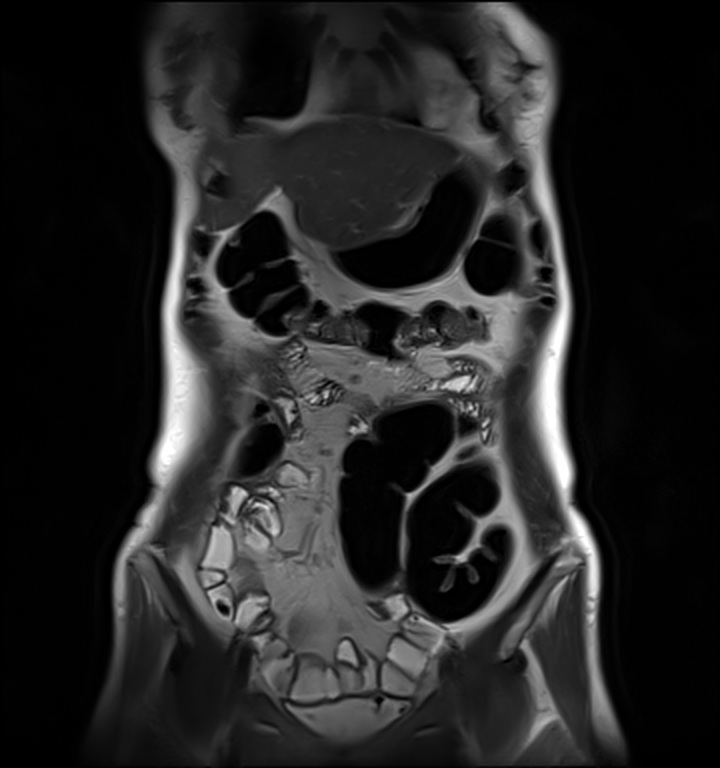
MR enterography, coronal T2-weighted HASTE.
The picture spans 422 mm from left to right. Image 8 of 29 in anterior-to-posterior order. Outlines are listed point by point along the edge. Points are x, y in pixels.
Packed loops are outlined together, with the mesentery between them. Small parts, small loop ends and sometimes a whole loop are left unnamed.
The slice passes through the stomach, the small intestine on both sides, the transverse colon on both sides and the sigmoid colon.
The stomach is seen at outline (458, 166) (469, 168) (483, 184) (485, 205) (471, 235) (457, 252) (453, 269) (443, 279) (425, 287) (388, 293) (368, 289) (336, 267) (332, 252) (387, 236) (409, 224) (426, 201) (432, 184).
The small intestine appears in 3 parts: outline (296, 328) (303, 328) (307, 338) (307, 357) (313, 371) (341, 384) (347, 397) (327, 407) (299, 406) (303, 437) (286, 441) (277, 459) (291, 460) (306, 470) (319, 472) (319, 481) (307, 489) (283, 490) (279, 500) (283, 531) (269, 551) (250, 553) (242, 545) (239, 525) (233, 530) (237, 549) (240, 556) (251, 560) (271, 598) (275, 631) (298, 654) (313, 654) (324, 662) (332, 661) (336, 642) (344, 636) (349, 636) (360, 650) (376, 658) (384, 657) (386, 644) (398, 626) (393, 621) (374, 619) (368, 602) (381, 598) (388, 582) (403, 582) (411, 607) (447, 630) (445, 647) (429, 662) (415, 693) (409, 697) (374, 691) (309, 705) (288, 701) (264, 683) (248, 638) (212, 609) (196, 581) (196, 562) (206, 543) (206, 530) (216, 513) (220, 490) (234, 479) (236, 450) (250, 429) (252, 398) (266, 397) (253, 379) (242, 381) (242, 356) (246, 352) (265, 354), minus the area inside outline (266, 430) (275, 430) (281, 440) (281, 447) (273, 457) (268, 455) (268, 444) (264, 441) and outline (250, 462) (263, 462) (263, 469) (255, 475) (246, 475) (244, 468); outline (356, 398) (367, 398) (377, 409) (371, 418) (369, 431) (352, 437) (348, 433) (348, 418); outline (382, 356) (399, 356) (424, 376) (438, 378) (452, 371) (450, 360) (456, 356) (469, 356) (487, 364) (491, 373) (503, 382) (503, 397) (493, 422) (493, 441) (484, 443) (480, 439) (473, 415) (456, 415) (433, 393) (396, 393) (396, 376) (388, 377) (376, 367).
Transverse colon, 2 separate parts: outline (260, 210) (273, 210) (283, 220) (293, 244) (291, 257) (299, 266) (299, 277) (307, 286) (311, 301) (323, 302) (332, 320) (368, 298) (381, 298) (412, 314) (432, 300) (445, 300) (454, 310) (464, 306) (481, 310) (487, 324) (485, 339) (470, 339) (455, 349) (446, 349) (432, 339) (413, 349) (404, 347) (403, 357) (376, 357) (353, 343) (312, 343) (304, 333) (303, 321) (281, 335) (262, 331) (253, 319) (232, 309) (228, 290) (218, 283) (214, 273) (216, 256) (226, 238); outline (500, 210) (509, 212) (519, 224) (525, 273) (521, 283) (507, 293) (480, 295) (468, 287) (462, 275) (462, 256) (476, 239) (482, 222).
Sigmoid colon, 2 separate parts: outline (412, 404) (443, 406) (451, 414) (453, 441) (429, 468) (425, 481) (405, 494) (399, 522) (401, 569) (408, 547) (406, 516) (412, 502) (428, 484) (457, 466) (458, 452) (470, 444) (483, 446) (483, 457) (499, 468) (499, 503) (491, 513) (473, 516) (471, 539) (455, 561) (465, 562) (470, 552) (480, 547) (484, 530) (492, 524) (507, 524) (515, 538) (511, 565) (489, 603) (455, 623) (438, 623) (418, 609) (406, 595) (401, 571) (381, 591) (370, 593) (358, 587) (346, 567) (340, 543) (338, 482) (346, 446) (360, 436) (371, 436) (372, 426) (382, 414); outline (460, 414) (473, 416) (477, 426) (471, 430) (469, 437) (463, 441) (458, 439) (456, 435) (458, 428) (454, 423) (456, 416).